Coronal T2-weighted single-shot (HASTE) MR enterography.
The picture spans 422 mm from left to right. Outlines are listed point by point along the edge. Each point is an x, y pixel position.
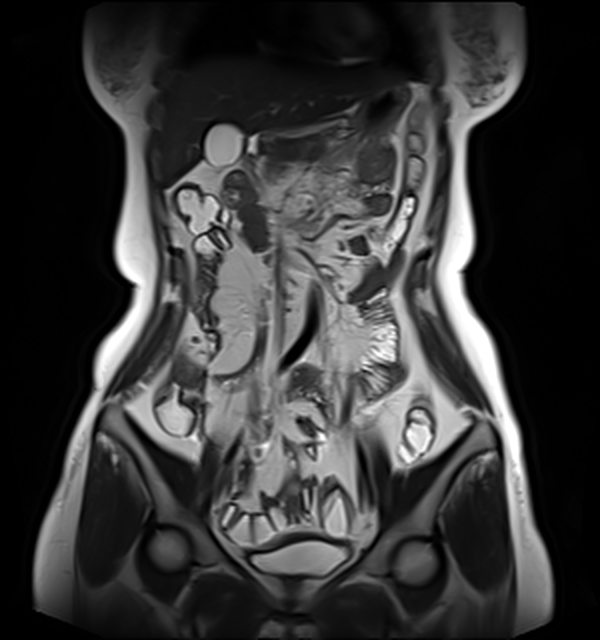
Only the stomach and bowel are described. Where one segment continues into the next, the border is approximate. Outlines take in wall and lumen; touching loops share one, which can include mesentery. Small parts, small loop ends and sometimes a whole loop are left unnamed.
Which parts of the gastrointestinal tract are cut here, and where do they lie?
The stomach lies at outline 398,84 409,88 411,101 401,114 395,129 388,131 379,143 362,147 359,153 345,163 318,161 320,154 328,147 324,143 323,133 304,133 293,139 288,139 285,135 262,139 260,132 264,130 301,126 331,118 336,114 353,114 372,94.
Duodenum: outline 254,132 259,134 259,161 255,167 248,169 242,161 242,148 246,136.
Jejunum/ileum, 9 separate parts: outline 196,366 207,372 205,393 197,400 201,402 197,411 184,399 188,378 194,373; outline 214,230 225,232 231,242 229,251 223,254 215,280 217,285 211,290 215,293 207,306 208,310 215,312 215,327 223,334 221,349 217,353 210,349 206,330 202,329 196,317 198,310 202,309 198,298 204,290 200,289 194,279 198,271 198,258 192,251 194,238; outline 264,286 271,288 273,292 265,304 269,310 269,339 265,363 269,368 269,415 273,439 265,459 255,464 251,493 247,497 236,499 228,495 226,480 232,460 244,443 242,436 246,433 248,411 246,394 252,384 248,383 237,389 218,389 214,387 212,380 218,374 233,374 248,363 256,343 256,310 264,303 260,301 258,292; outline 282,436 297,444 295,455 299,458 299,477 317,476 317,521 307,533 282,533 271,543 258,543 254,537 253,543 238,545 218,529 220,510 226,502 235,502 244,512 262,511 260,492 263,490 266,496 273,496 282,487 284,466 292,459 282,449; outline 232,170 245,172 247,181 257,194 257,207 263,214 265,231 269,236 267,247 259,253 254,253 240,235 244,227 238,219 240,212 228,209 222,199 222,194 226,191 224,176; outline 398,248 405,250 405,261 383,299 397,314 397,359 409,366 407,381 383,398 377,413 363,427 352,427 349,419 343,423 328,421 316,409 313,399 302,399 297,403 286,399 284,388 296,366 311,366 320,372 334,374 360,373 356,364 368,347 376,324 362,317 356,311 355,303 348,303 348,294 364,281 372,266 379,264 385,268; outline 296,416 311,418 325,436 315,457 310,457 302,449 304,442 310,438 298,431 294,421; outline 370,226 381,228 383,235 377,240 375,247 371,248 369,255 356,257 340,251 340,238 363,234; outline 370,144 393,144 397,152 395,183 385,192 393,196 393,203 383,215 364,205 364,196 352,187 354,168 358,165 362,148.
Appendix: outline 202,402 207,404 207,411 205,412 207,441 205,443 200,441 200,438 198,437 200,434 196,431 196,424 198,423 198,408.
The cecum is seen at outline 166,376 175,376 185,382 181,397 195,408 195,433 191,437 174,437 154,421 152,394.
The ascending colon is seen at outline 180,352 185,352 187,359 195,364 193,373 187,379 168,375 170,366 178,359.
The transverse colon appears in 2 parts: outline 180,182 195,182 204,192 213,194 229,212 229,227 210,229 197,235 188,233 184,222 170,207 170,194; outline 416,102 425,104 425,179 417,190 419,207 411,222 411,231 401,245 394,247 384,243 384,228 396,209 402,185 406,120.
Sigmoid colon, 2 separate parts: outline 328,476 337,476 341,480 353,504 351,529 345,537 330,537 322,525 318,492; outline 418,394 425,394 435,406 437,437 431,451 417,461 404,465 396,459 396,450 402,443 402,430 406,425 410,398.